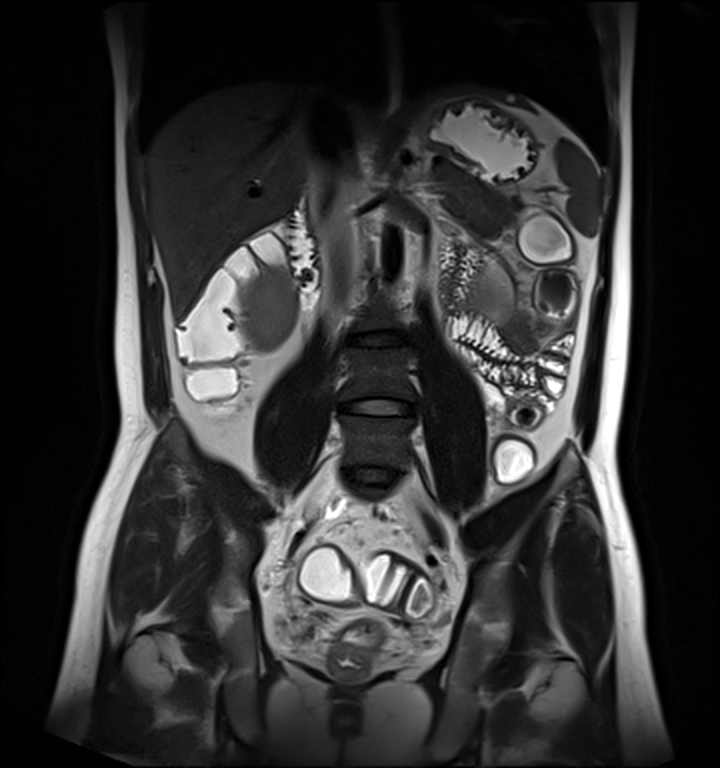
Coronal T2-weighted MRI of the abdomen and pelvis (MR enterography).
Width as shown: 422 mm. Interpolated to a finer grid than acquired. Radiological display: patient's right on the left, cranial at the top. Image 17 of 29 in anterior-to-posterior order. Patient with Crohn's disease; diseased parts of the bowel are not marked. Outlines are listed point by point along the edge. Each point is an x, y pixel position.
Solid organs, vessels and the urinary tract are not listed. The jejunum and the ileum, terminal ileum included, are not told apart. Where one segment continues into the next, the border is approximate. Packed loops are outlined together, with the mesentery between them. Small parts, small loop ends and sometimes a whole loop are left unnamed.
Seen on this image: the stomach on the patient's left, the duodenum on the patient's right, the small intestine, the ascending colon on the patient's right, the descending colon on the patient's left, the sigmoid colon on both sides of the midline and the rectum.
The stomach lies at outline 464,98 489,102 529,126 541,144 537,165 529,175 503,185 484,183 451,151 428,141 426,130 432,118 446,104.
The duodenum is seen at outline 302,194 309,204 309,223 317,238 321,258 323,293 313,311 300,309 296,284 284,261 282,242 270,231.
Small intestine, 2 separate parts: outline 336,496 347,496 349,509 343,517 326,521 322,517 324,506; outline 442,218 464,240 491,246 497,254 497,261 490,263 471,286 467,305 472,310 501,322 523,302 548,326 558,330 573,328 575,349 565,391 545,417 535,403 525,399 518,401 505,419 488,415 478,376 454,347 444,327 438,289.
The ascending colon is seen at outline 268,230 279,238 285,257 279,267 262,267 261,273 237,294 239,311 235,323 245,340 245,351 237,358 241,389 231,415 212,417 184,391 172,328 228,254.
The descending colon appears in 3 parts: outline 502,434 531,442 537,456 535,467 513,485 500,485 492,475 490,452 494,440; outline 524,400 543,412 541,423 531,431 512,427 506,421 508,412; outline 534,210 555,212 577,244 577,255 569,269 577,278 579,309 571,325 542,319 532,305 532,284 542,268 520,255 516,230.
The sigmoid colon lies at outline 324,542 337,544 354,566 376,550 393,550 409,558 435,584 437,605 433,613 421,621 406,621 369,605 344,609 312,601 298,589 296,572 304,554.
The rectum is seen at outline 360,618 379,622 385,637 371,658 369,675 348,683 328,671 326,660 338,632.